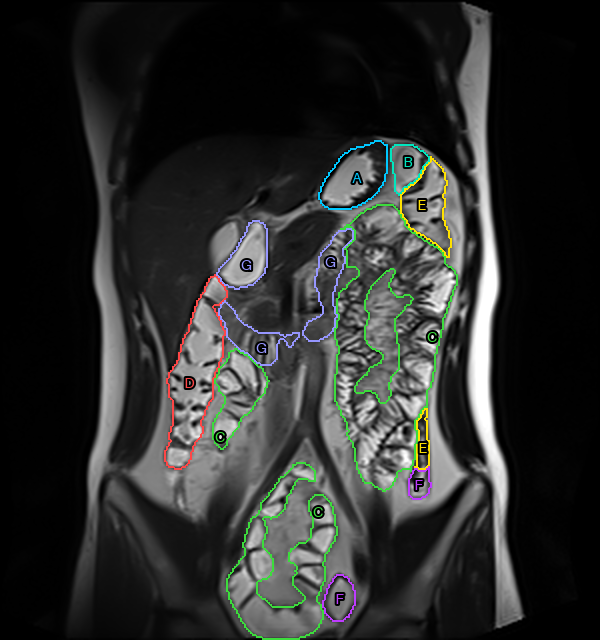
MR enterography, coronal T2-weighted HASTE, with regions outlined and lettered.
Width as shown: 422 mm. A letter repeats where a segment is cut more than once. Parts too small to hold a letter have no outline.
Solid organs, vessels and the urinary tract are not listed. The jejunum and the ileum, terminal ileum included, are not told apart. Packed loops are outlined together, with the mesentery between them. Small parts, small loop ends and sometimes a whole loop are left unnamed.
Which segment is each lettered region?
A: stomach
B: transverse colon
C: jejunum/ileum
D: ascending colon
E: descending colon
F: sigmoid colon
G: duodenum